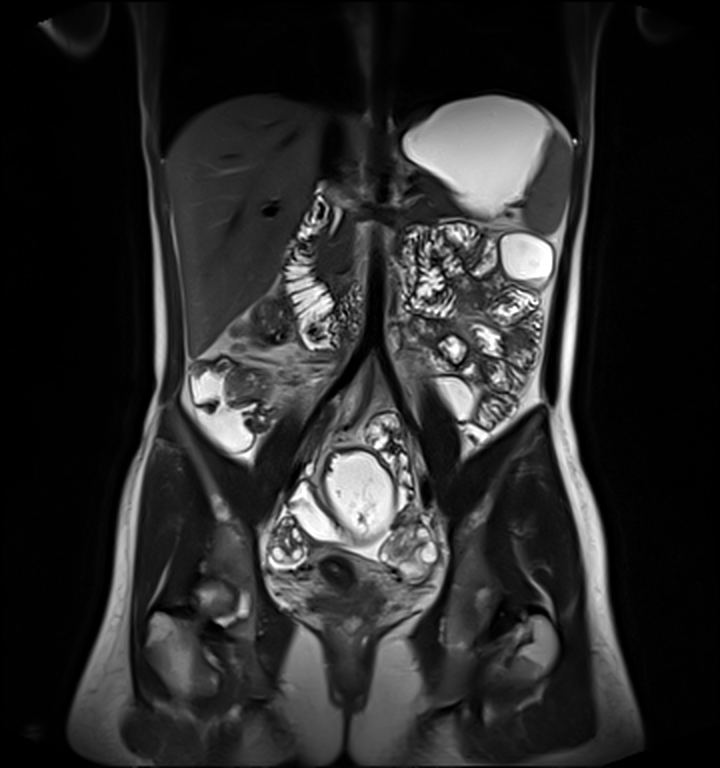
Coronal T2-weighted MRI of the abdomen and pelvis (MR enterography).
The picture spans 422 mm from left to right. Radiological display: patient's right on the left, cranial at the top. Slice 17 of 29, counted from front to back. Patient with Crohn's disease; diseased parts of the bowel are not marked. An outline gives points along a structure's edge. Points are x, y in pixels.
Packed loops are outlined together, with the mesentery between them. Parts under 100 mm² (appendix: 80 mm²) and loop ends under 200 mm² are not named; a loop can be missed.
The slice passes through the stomach on the left side, the duodenum on both sides, the jejunum/ileum on both sides, the cecum on the right side, the ascending colon on the right side, the descending colon on the left side and the sigmoid colon.
Stomach: outline (482, 92) (501, 92) (529, 100) (549, 116) (553, 126) (545, 165) (529, 186) (525, 199) (491, 221) (470, 219) (460, 213) (440, 182) (406, 161) (398, 147) (400, 134) (438, 104).
The duodenum lies in 2 separate regions: outline (318, 186) (333, 206) (333, 223) (329, 233) (317, 242) (317, 273) (336, 298) (352, 280) (363, 286) (359, 333) (337, 351) (308, 351) (300, 345) (290, 306) (280, 293) (280, 274) (292, 232); outline (414, 222) (427, 224) (433, 229) (415, 250) (413, 291) (407, 303) (398, 309) (402, 278) (390, 267) (390, 258) (396, 253) (396, 236).
The jejunum/ileum appears in 4 parts: outline (242, 360) (261, 364) (269, 374) (269, 401) (275, 408) (275, 421) (261, 433) (256, 433) (260, 402) (254, 399) (238, 403) (230, 395) (230, 372); outline (316, 452) (319, 455) (313, 460) (313, 473) (309, 478) (315, 495) (353, 547) (310, 543) (282, 507); outline (384, 410) (395, 412) (399, 418) (405, 451) (409, 454) (415, 478) (413, 501) (401, 513) (396, 505) (398, 484) (394, 474) (364, 441) (366, 422); outline (446, 220) (471, 222) (497, 240) (501, 273) (510, 282) (537, 292) (543, 312) (535, 363) (515, 411) (502, 419) (483, 443) (471, 449) (464, 449) (458, 424) (474, 419) (484, 395) (482, 388) (449, 373) (432, 377) (424, 348) (410, 343) (400, 325) (400, 308) (408, 303) (416, 283) (416, 252) (434, 228).
The cecum occupies outline (254, 400) (259, 402) (255, 441) (243, 453) (230, 453) (218, 445) (196, 417) (194, 406) (200, 410) (213, 410) (218, 406).
The ascending colon appears in 2 parts: outline (214, 352) (227, 352) (241, 360) (229, 372) (229, 395) (237, 403) (200, 409) (184, 393) (184, 370) (192, 358); outline (266, 298) (275, 298) (285, 308) (289, 316) (289, 339) (281, 347) (252, 347) (234, 353) (230, 349) (234, 342) (243, 342) (248, 348) (250, 344) (247, 337) (232, 339) (230, 328) (245, 326) (248, 312).
Descending colon: outline (510, 230) (535, 234) (553, 246) (555, 269) (543, 287) (534, 289) (504, 273) (498, 240).
Sigmoid colon, 2 separate parts: outline (346, 446) (363, 446) (375, 452) (397, 484) (391, 529) (365, 545) (354, 545) (338, 529) (320, 485) (326, 456); outline (436, 374) (455, 376) (465, 386) (473, 416) (469, 421) (460, 423) (448, 407) (446, 398) (430, 387) (430, 380).